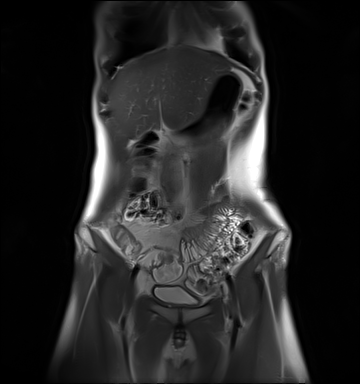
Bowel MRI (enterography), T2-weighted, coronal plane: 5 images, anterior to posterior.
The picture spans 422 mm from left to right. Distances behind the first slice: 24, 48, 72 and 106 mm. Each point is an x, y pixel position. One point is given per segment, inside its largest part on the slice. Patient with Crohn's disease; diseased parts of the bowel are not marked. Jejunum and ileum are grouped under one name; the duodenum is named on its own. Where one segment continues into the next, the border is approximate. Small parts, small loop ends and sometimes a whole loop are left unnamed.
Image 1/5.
Stomach (227, 87), small intestine (235, 218), transverse colon (145, 207), descending colon (238, 245), sigmoid colon (196, 279).
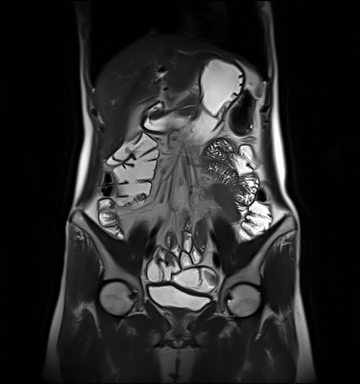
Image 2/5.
Stomach (221, 82), duodenum (159, 106), small intestine (251, 183), ascending colon (108, 186), transverse colon (134, 164), descending colon (258, 220), sigmoid colon (203, 279).
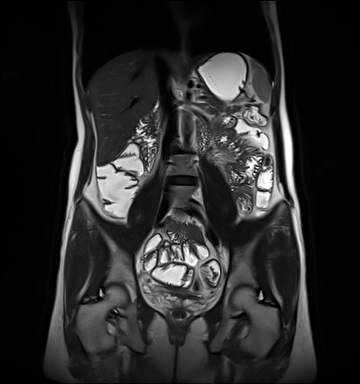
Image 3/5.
Stomach (225, 74), duodenum (146, 135), small intestine (251, 164), cecum (107, 208), ascending colon (117, 182), transverse colon (250, 132), descending colon (265, 180), sigmoid colon (173, 275).
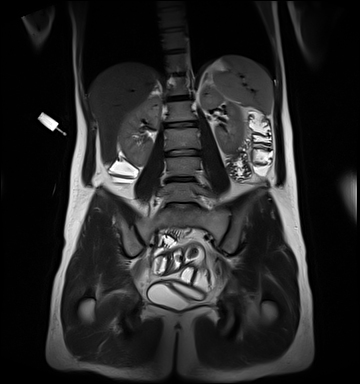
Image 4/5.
Stomach (219, 65), small intestine (239, 163), ascending colon (122, 172), descending colon (262, 154), sigmoid colon (190, 257), rectum (172, 294).
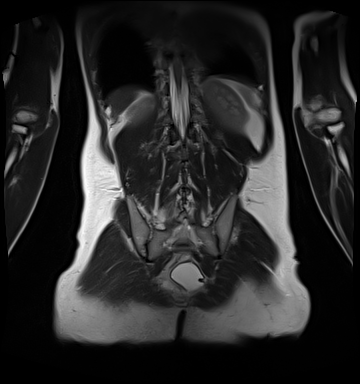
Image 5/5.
Rectum (186, 273).
In order along the tract: stomach on images 1, 2, 3 and 4; duodenum on images 2 and 3; small intestine on images 1, 2, 3 and 4; cecum on image 3; ascending colon on images 2, 3 and 4; transverse colon on images 1, 2 and 3; descending colon on images 1, 2, 3 and 4; sigmoid colon on images 1, 2, 3 and 4; rectum on images 4 and 5.